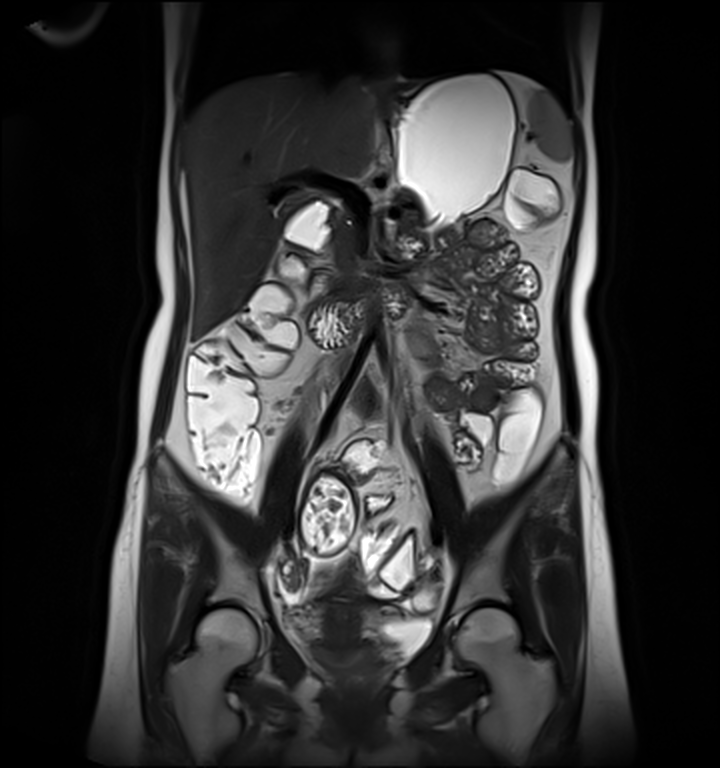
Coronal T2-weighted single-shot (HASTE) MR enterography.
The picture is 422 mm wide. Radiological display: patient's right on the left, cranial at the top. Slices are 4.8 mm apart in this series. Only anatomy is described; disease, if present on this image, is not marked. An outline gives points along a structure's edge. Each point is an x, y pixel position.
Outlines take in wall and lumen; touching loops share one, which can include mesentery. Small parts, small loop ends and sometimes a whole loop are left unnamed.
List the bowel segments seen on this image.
This slice shows the stomach on both sides, the duodenum on both sides, the small bowel on both sides, the cecum on the right side, the ascending colon on the right side, the transverse colon on the left side, the descending colon on the left side and the sigmoid colon.
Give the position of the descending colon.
Outline 518,386 537,386 547,402 541,439 523,455 514,455 509,449 502,451 498,445 498,416 506,396; outline 550,180 557,182 563,203 555,217 544,219 534,205 534,198.
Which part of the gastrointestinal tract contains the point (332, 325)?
Duodenum.
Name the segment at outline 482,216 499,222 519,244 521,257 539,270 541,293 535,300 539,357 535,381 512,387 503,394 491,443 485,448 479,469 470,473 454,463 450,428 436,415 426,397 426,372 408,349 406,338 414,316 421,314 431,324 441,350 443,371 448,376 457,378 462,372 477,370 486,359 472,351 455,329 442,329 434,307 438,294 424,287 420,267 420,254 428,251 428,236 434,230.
Small bowel.